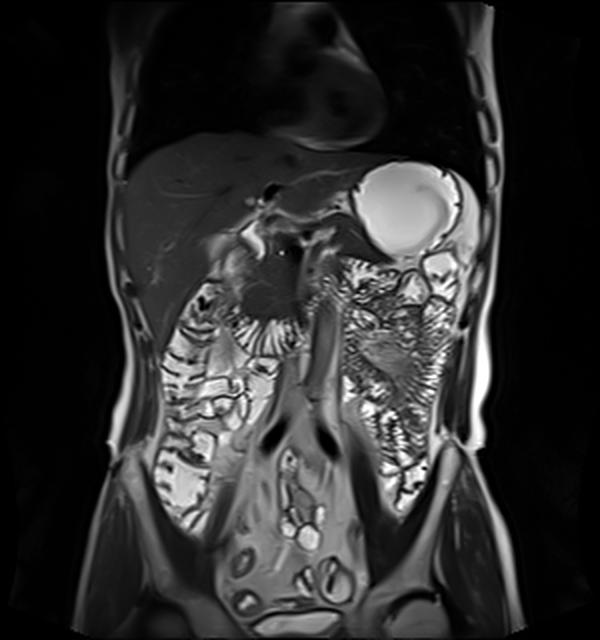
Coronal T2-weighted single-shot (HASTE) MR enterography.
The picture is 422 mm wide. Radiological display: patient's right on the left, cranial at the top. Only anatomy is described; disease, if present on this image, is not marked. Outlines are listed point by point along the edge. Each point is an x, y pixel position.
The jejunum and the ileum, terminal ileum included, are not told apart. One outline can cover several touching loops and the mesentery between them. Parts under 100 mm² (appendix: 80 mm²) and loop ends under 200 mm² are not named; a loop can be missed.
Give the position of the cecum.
Outline (154, 484) (169, 484) (178, 490) (193, 490) (198, 496) (209, 488) (209, 495) (199, 502) (209, 512) (209, 519) (199, 535) (190, 535) (178, 523) (164, 507).
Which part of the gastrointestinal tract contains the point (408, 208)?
Stomach.
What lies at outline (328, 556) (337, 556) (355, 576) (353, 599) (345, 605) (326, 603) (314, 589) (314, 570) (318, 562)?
Sigmoid colon.
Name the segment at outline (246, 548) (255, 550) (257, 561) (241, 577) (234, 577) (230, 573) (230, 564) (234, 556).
Small intestine (jejunum and ileum).
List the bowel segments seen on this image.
The slice passes through the stomach on both sides, the duodenum on both sides, the small intestine (jejunum and ileum) on both sides, the cecum on the right side, the ascending colon on the right side, the transverse colon on both sides, the descending colon on the left side and the sigmoid colon.